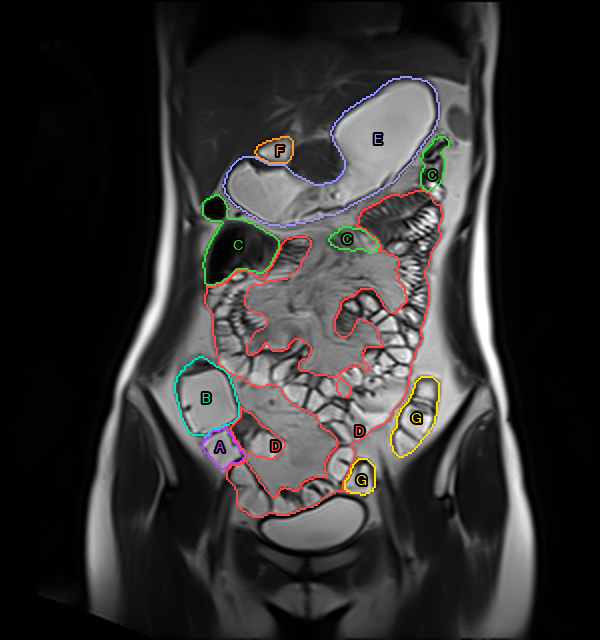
Coronal T2-weighted single-shot (HASTE) MR enterography, with lettered outlines.
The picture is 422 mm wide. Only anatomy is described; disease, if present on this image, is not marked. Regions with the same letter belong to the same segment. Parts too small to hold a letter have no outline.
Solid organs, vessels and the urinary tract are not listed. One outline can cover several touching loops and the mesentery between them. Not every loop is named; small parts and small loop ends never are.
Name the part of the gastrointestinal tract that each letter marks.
A: cecum
B: ascending colon
C: transverse colon
D: small intestine (jejunum and ileum)
E: stomach
F: duodenum
G: sigmoid colon